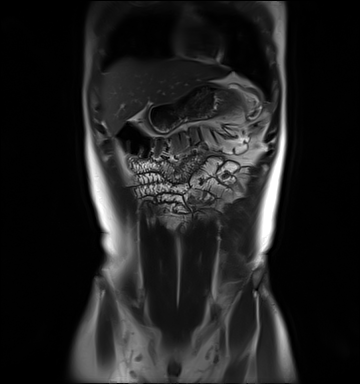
Coronal T2-weighted single-shot (HASTE) MR enterography: 5 slices, ordered from front to back.
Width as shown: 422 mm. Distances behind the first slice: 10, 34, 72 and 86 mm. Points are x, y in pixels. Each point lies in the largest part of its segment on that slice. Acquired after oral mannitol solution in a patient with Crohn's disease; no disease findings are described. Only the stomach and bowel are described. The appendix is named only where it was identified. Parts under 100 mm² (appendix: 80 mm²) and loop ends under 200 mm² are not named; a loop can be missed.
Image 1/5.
Stomach (206, 102), small intestine (233, 167), transverse colon (233, 139), descending colon (255, 128).
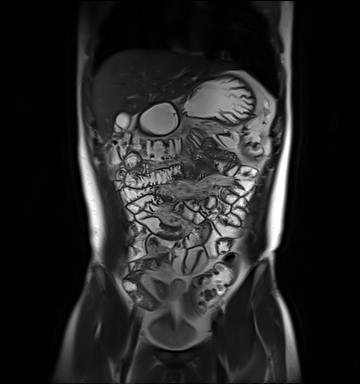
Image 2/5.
Stomach (227, 99), small intestine (248, 185), transverse colon (161, 149), descending colon (250, 145), sigmoid colon (205, 291).
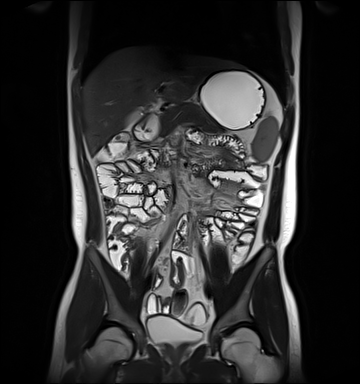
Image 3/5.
Stomach (236, 99), duodenum (195, 137), small intestine (129, 229), cecum (117, 246), ascending colon (114, 214), transverse colon (118, 148), descending colon (261, 171), sigmoid colon (246, 240).
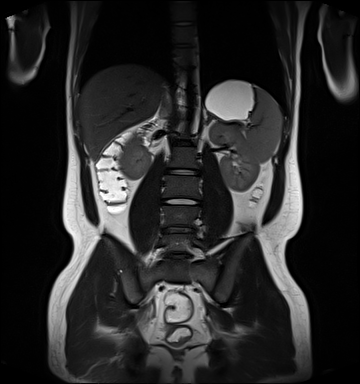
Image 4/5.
Stomach (232, 100), duodenum (147, 129), ascending colon (113, 188), descending colon (255, 196), sigmoid colon (173, 297), rectum (177, 333).
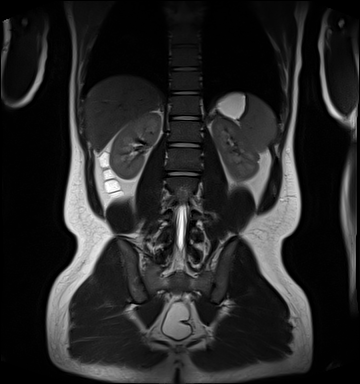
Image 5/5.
Stomach (233, 105), ascending colon (112, 187), rectum (175, 325).
Summary: stomach (images 1, 2, 3, 4 and 5); duodenum (images 3 and 4); small intestine (images 1, 2 and 3); cecum (image 3); ascending colon (images 3, 4 and 5); transverse colon (images 1, 2 and 3); descending colon (images 1, 2, 3 and 4); sigmoid colon (images 2, 3 and 4); rectum (images 4 and 5).